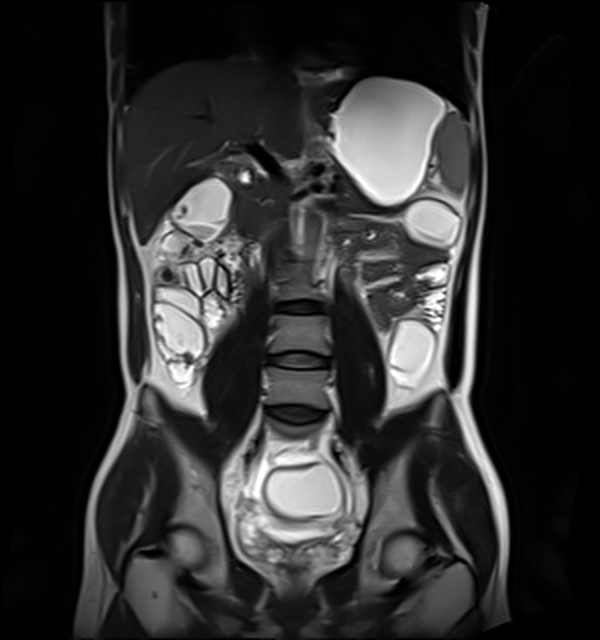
Bowel MRI (enterography), T2-weighted, coronal plane.
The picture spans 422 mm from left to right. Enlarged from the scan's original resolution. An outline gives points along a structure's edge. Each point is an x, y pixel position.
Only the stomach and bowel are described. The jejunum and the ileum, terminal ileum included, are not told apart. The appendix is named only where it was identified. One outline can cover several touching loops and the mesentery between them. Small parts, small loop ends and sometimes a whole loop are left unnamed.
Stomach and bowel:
- Stomach: outline 368,74 413,78 431,86 447,100 447,113 433,140 427,181 415,197 393,209 370,205 330,157 324,141 328,110 356,78
- Duodenum: outline 240,164 251,164 255,168 255,181 249,187 234,185 234,170; outline 254,240 263,244 263,267 257,273 248,269 244,259 246,242
- Small intestine: outline 226,232 237,234 243,240 245,293 239,303 227,308 225,319 217,329 206,329 202,323 200,298 180,281 176,268 199,258; outline 262,460 267,462 267,471 259,488 259,495 250,499 242,493 242,488 254,479; outline 346,216 399,222 414,242 447,254 447,301 439,331 422,317 417,307 410,307 387,331 376,327 362,282 352,277 350,268 340,261 330,237 334,222
- Cecum: outline 170,358 197,362 197,375 191,387 180,389 172,381 164,363 164,360
- Ascending colon: outline 164,268 182,288 199,298 201,323 207,332 207,349 199,359 162,359 156,349 150,319 150,290 156,274; outline 208,176 225,180 233,192 233,199 227,225 209,245 202,247 178,231 168,210 192,184
- Transverse colon: outline 166,214 169,214 180,234 201,248 199,253 177,261 158,259 154,238
- Descending colon: outline 410,308 417,308 433,328 437,334 437,347 423,379 411,389 402,389 388,371 386,350 396,320; outline 418,198 443,200 459,212 461,233 453,245 426,245 412,239 406,231 402,219 404,212; outline 434,170 439,170 443,183 450,190 461,190 463,195 461,197 452,197 445,191 432,189 430,187 430,178 434,175
- Sigmoid colon: outline 288,448 317,450 335,468 343,482 343,503 333,515 305,523 290,523 272,515 266,507 262,482 274,465 268,458